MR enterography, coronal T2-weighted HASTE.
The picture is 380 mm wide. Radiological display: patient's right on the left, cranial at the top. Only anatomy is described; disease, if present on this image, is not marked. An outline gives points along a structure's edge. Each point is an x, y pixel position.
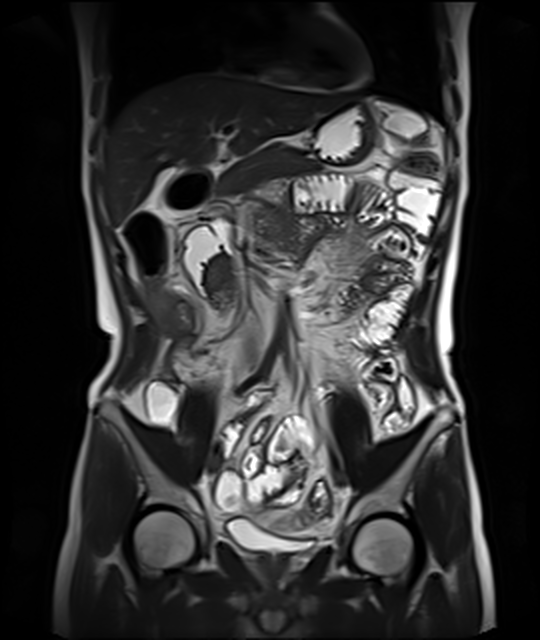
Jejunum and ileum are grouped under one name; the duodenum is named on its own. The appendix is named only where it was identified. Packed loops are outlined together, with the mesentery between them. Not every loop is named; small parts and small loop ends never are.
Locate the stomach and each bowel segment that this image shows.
The slice passes through the stomach on both sides of the midline, the jejunum/ileum on both sides of the midline, the ascending colon to the right of the midline, the transverse colon on both sides of the midline, the descending colon to the left of the midline and the sigmoid colon.
The stomach appears in 2 parts: outline (194, 170) (205, 170) (211, 174) (209, 197) (195, 209) (170, 209) (164, 203) (166, 184) (180, 174); outline (354, 102) (365, 104) (371, 114) (371, 149) (355, 165) (340, 167) (324, 163) (310, 149) (312, 130) (322, 118).
Jejunum/ileum, 5 separate parts: outline (188, 332) (195, 336) (193, 345) (182, 345) (171, 360) (171, 369) (181, 378) (185, 393) (179, 396) (179, 407) (171, 423) (154, 425) (144, 409) (144, 386) (158, 379) (158, 374) (162, 371) (162, 354) (168, 344) (172, 340) (183, 338); outline (220, 258) (233, 258) (237, 262) (237, 307) (233, 311) (218, 311) (202, 297) (206, 268); outline (288, 414) (301, 414) (315, 428) (315, 449) (310, 451) (304, 447) (303, 453) (294, 451) (289, 456) (295, 474) (293, 485) (279, 495) (268, 497) (263, 505) (244, 503) (233, 513) (218, 509) (212, 501) (212, 482) (216, 474) (222, 468) (240, 465) (250, 434) (264, 416) (271, 416) (271, 432); outline (256, 388) (269, 388) (273, 397) (249, 418) (231, 457) (222, 459) (218, 441) (220, 430) (228, 420) (246, 409) (246, 396); outline (320, 172) (341, 172) (387, 190) (395, 202) (393, 223) (406, 234) (425, 242) (423, 257) (413, 262) (415, 291) (397, 332) (397, 359) (407, 377) (402, 373) (395, 386) (395, 403) (377, 411) (370, 409) (360, 395) (360, 374) (344, 357) (344, 346) (348, 336) (356, 331) (362, 310) (346, 315) (338, 305) (338, 292) (354, 279) (358, 266) (370, 255) (362, 232) (350, 223) (335, 237) (314, 241) (297, 265) (292, 265) (287, 253) (276, 249) (267, 237) (258, 233) (262, 208) (270, 204) (287, 208) (280, 203) (280, 198) (288, 191) (290, 182) (307, 180).
Ascending colon: outline (136, 210) (151, 210) (167, 230) (173, 299) (181, 308) (187, 328) (187, 333) (179, 339) (164, 339) (144, 311) (136, 272) (118, 231) (118, 222).
The transverse colon lies in 2 separate regions: outline (216, 218) (225, 218) (241, 228) (245, 241) (235, 253) (222, 253) (207, 264) (203, 278) (203, 295) (197, 296) (205, 314) (205, 323) (199, 329) (188, 329) (182, 308) (174, 299) (174, 284) (183, 282) (192, 287) (182, 267) (184, 236) (190, 228) (198, 224) (209, 224); outline (376, 100) (411, 108) (423, 114) (429, 122) (429, 143) (421, 151) (406, 155) (399, 167) (387, 176) (385, 183) (366, 175) (380, 131) (374, 117).
The descending colon appears in 2 parts: outline (402, 374) (413, 384) (417, 396) (417, 411) (399, 429) (384, 431) (380, 427) (380, 414) (396, 403); outline (422, 150) (435, 150) (439, 160) (437, 177) (443, 186) (441, 213) (435, 220) (431, 239) (418, 239) (394, 223) (394, 192) (386, 185) (388, 176) (400, 167) (406, 156).
The sigmoid colon lies in 2 separate regions: outline (294, 452) (303, 454) (311, 462) (311, 477) (307, 487) (299, 501) (289, 509) (268, 511) (264, 502) (287, 492) (294, 485) (296, 474) (294, 464) (290, 461); outline (318, 478) (325, 478) (331, 490) (331, 515) (319, 521) (310, 521) (307, 527) (300, 525) (297, 529) (276, 529) (272, 525) (276, 518) (295, 516) (306, 505) (308, 492).